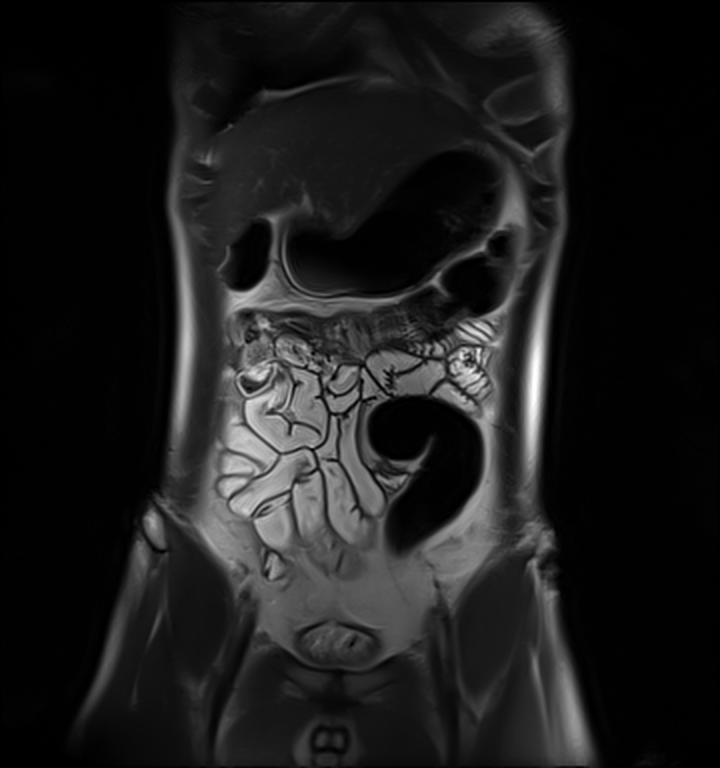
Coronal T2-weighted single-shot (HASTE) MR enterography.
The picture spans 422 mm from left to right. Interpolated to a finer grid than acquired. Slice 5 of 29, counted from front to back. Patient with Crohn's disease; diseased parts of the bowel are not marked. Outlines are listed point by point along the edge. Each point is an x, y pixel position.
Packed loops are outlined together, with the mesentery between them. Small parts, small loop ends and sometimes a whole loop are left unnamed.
Stomach: outline 458,146 475,148 495,158 505,170 501,209 479,243 446,259 417,287 391,297 322,299 304,295 288,285 278,259 280,226 288,216 317,214 338,228 349,228 369,214 416,162.
The small intestine lies at outline 244,308 263,310 274,328 304,338 319,338 326,350 339,350 348,360 363,360 380,348 403,344 412,336 437,338 460,320 485,318 495,324 495,337 489,344 491,357 485,368 491,391 479,405 460,405 425,395 398,395 380,401 363,416 359,430 363,449 409,470 409,479 389,496 383,513 375,520 371,545 357,552 357,571 351,577 324,573 301,549 296,549 287,556 291,562 289,579 266,579 260,567 260,544 250,522 234,515 216,493 224,414 228,406 242,403 234,385 232,366 238,348 230,337 230,322.
Transverse colon, 2 separate parts: outline 256,216 265,218 271,226 271,245 263,283 257,289 250,287 240,291 226,285 218,270 230,257 230,246 236,234; outline 504,228 515,230 517,243 507,272 503,303 491,313 458,319 439,335 412,335 403,343 384,345 363,359 348,359 339,349 326,349 319,337 274,321 274,312 286,308 299,308 316,316 336,312 369,316 422,288 435,286 441,290 440,276 450,264 483,252 490,236.
The sigmoid colon is seen at outline 398,396 425,396 459,408 479,428 483,442 481,479 463,511 405,555 394,555 388,549 384,524 392,502 408,487 428,450 409,461 386,461 372,451 366,435 368,414 378,404.